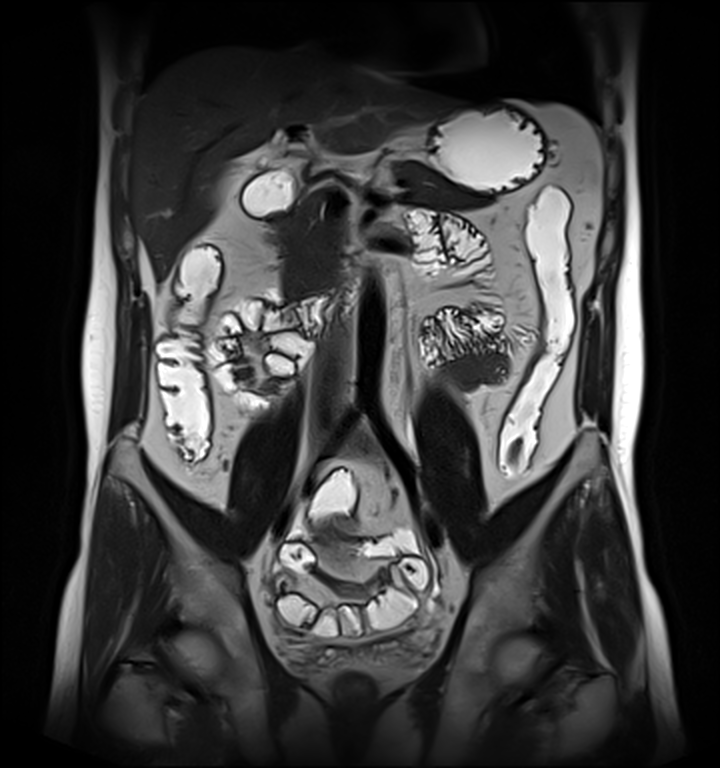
Coronal T2-weighted MRI of the abdomen and pelvis (MR enterography).
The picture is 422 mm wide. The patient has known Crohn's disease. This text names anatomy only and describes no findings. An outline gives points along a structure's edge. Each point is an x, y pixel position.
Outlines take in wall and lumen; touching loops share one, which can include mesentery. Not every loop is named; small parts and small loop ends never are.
The slice passes through the stomach on the patient's left, the duodenum on both sides of the midline, the small bowel on both sides of the midline, the ascending colon on the patient's right, the transverse colon on the patient's right, the descending colon on the patient's left, the sigmoid colon and the rectum.
Stomach: outline 500,104 525,110 543,128 547,161 541,173 517,191 503,195 474,193 442,177 428,163 432,128 462,108.
The duodenum appears in 3 parts: outline 274,166 293,170 299,182 299,199 283,215 267,221 250,219 238,205 240,186 252,174; outline 348,280 359,280 359,285 347,323 334,325 321,339 306,337 290,323 286,313 290,304 308,294 333,290; outline 412,206 427,206 439,214 445,259 437,267 414,259 416,246 402,219 404,210.
Small bowel, 3 separate parts: outline 268,288 281,290 289,302 285,308 289,323 315,342 315,351 287,391 276,395 269,407 250,411 242,409 214,383 204,365 204,346 224,310 242,298 261,296, minus the area inside outline 252,350 261,356 263,379 258,379 258,374 256,373 256,368 252,363 252,356 250,355; outline 296,522 305,526 305,539 315,550 319,567 356,584 365,584 386,565 383,559 352,555 350,546 360,539 358,536 381,536 400,526 411,528 421,551 431,560 429,585 419,609 389,631 361,637 320,639 288,629 274,613 268,576 278,546, minus the area inside outline 304,574 313,576 345,601 320,605 306,597 296,589 298,576; outline 438,212 459,214 485,234 495,268 491,291 503,302 505,325 511,328 523,324 537,332 531,347 515,352 511,375 503,385 462,389 443,369 428,369 418,355 422,320 440,306 465,306 478,295 473,285 447,269 442,271 446,252.
The ascending colon occupies outline 182,256 200,262 221,260 225,266 219,293 201,328 203,367 213,396 215,429 211,451 197,464 195,473 186,471 166,437 154,377 154,342 166,331 166,318 174,299 170,282.
The transverse colon occupies outline 202,242 215,244 223,254 223,261 200,261 182,255 188,248.
The descending colon is seen at outline 544,184 561,186 573,200 567,237 577,327 561,375 543,408 539,445 531,467 519,477 508,479 496,465 496,432 540,337 540,304 522,226 526,206.
Sigmoid colon: outline 338,466 351,470 359,484 359,527 355,532 359,539 349,546 349,559 339,565 322,553 306,523 306,508 316,486.
The rectum occupies outline 346,670 365,672 375,680 377,695 369,705 346,709 334,701 332,682.